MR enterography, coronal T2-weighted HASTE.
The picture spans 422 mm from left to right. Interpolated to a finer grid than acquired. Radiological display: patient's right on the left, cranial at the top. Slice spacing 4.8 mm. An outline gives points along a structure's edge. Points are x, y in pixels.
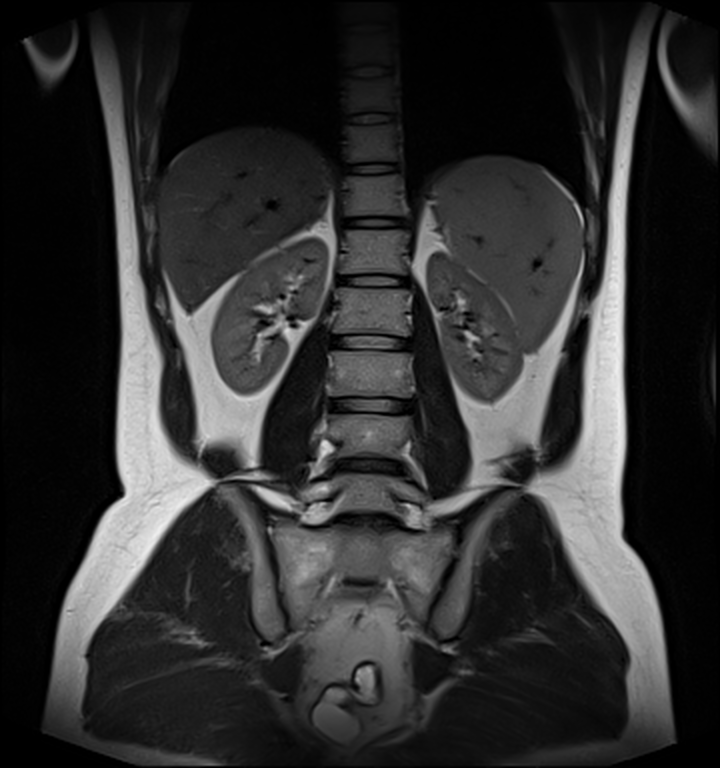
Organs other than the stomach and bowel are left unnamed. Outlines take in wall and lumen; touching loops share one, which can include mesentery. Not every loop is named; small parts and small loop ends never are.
The slice passes through the rectum.
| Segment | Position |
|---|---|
| rectum | outline 362,660 373,660 381,668 383,699 375,707 361,710 363,737 351,747 340,747 312,729 308,714 322,688 330,682 347,682 352,668 |